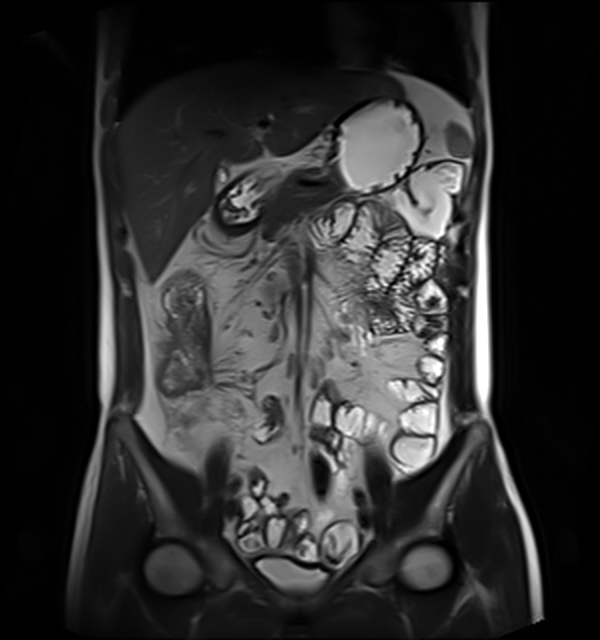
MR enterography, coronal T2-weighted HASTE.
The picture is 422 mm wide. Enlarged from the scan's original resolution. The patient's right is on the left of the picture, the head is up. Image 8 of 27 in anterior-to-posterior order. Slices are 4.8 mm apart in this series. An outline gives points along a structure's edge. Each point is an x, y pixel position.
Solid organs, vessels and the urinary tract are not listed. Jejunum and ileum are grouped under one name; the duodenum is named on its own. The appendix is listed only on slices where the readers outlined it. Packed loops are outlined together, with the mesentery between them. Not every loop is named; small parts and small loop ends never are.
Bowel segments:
- Stomach: outline 242,170 255,172 265,182 267,193 259,204 257,227 249,231 226,233 216,225 212,217 214,206 224,186 228,185 234,174; outline 382,96 403,98 413,104 423,122 425,143 411,171 395,187 375,195 350,193 326,159 328,152 332,151 332,132 338,118 348,110
- Duodenum: outline 274,280 281,282 283,286 283,295 277,301 270,299 266,293 268,284
- Small intestine (jejunum and ileum): outline 200,370 209,372 211,376 209,385 203,389 194,387 192,383 194,374; outline 252,468 259,468 265,474 270,496 282,492 289,494 289,501 283,508 286,512 305,508 312,518 326,512 333,516 333,523 317,540 317,561 308,563 269,549 244,553 236,545 240,498 248,493 248,474; outline 268,394 275,396 281,404 283,427 279,435 271,441 256,443 252,430 264,421 260,402; outline 340,200 379,200 395,214 410,236 426,240 445,238 449,242 449,343 441,378 437,431 418,433 402,429 398,414 408,404 386,387 386,382 392,378 420,377 416,360 424,353 422,340 408,331 384,335 373,345 358,347 344,335 336,298 352,279 352,268 340,261 333,249 316,249 310,239 312,220 329,212; outline 324,384 333,386 338,400 359,404 387,422 383,433 351,448 349,461 343,470 347,476 347,497 341,507 332,503 336,493 332,460 329,455 318,451 316,442 310,439 310,406
- Cecum: outline 168,352 211,360 213,379 209,371 200,369 191,378 193,387 197,388 195,393 184,393 179,397 162,395 156,387 156,364 165,362
- Ascending colon: outline 182,270 195,272 207,292 207,313 211,324 207,357 179,351 166,353 170,338 174,336 168,331 168,314 162,305 162,292 166,280
- Transverse colon: outline 444,158 465,164 465,181 455,202 453,225 443,239 414,237 404,229 396,214 382,203 382,196 401,184 416,166
- Sigmoid colon: outline 316,450 331,464 333,477 325,501 318,501 312,487 310,454; outline 334,520 351,520 363,536 359,553 343,565 332,565 320,557 318,542; outline 400,428 418,434 437,432 437,449 431,461 423,469 409,475 396,469 388,451 390,440